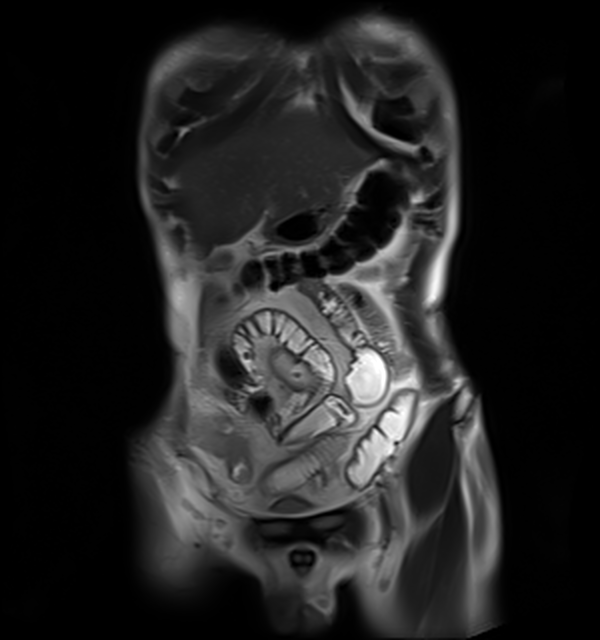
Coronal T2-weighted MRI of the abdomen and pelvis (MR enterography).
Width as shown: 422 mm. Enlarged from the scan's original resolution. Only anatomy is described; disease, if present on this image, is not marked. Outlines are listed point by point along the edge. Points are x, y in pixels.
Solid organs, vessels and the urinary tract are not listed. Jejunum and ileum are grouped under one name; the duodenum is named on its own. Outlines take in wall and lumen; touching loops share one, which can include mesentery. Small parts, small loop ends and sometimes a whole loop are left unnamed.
The slice passes through the stomach, the small intestine on both sides of the midline, the transverse colon on both sides of the midline and the sigmoid colon on the patient's left.
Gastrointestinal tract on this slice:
- Stomach: outline 324,206 337,206 339,215 309,243 280,245 268,241 262,233 266,222 279,222 292,214 317,210
- Small intestine: outline 300,282 323,282 336,292 342,284 349,284 371,298 385,316 393,340 391,377 387,393 377,405 355,408 357,423 345,432 347,447 335,460 335,471 327,483 315,491 302,489 295,495 278,499 260,489 258,480 262,472 308,442 280,445 272,439 263,421 251,413 236,411 222,395 228,384 216,369 216,354 230,343 234,326 252,312 260,308 283,310 331,354 337,370 333,391 347,398 344,374 348,371 352,354 336,337 314,302 298,289, not counting the area inside outline 352,310 357,314 357,317 361,320 361,323 365,326 365,331 364,331 364,330 362,329 359,325 358,325 358,322 356,321 356,318 354,317 354,314 352,313 and outline 264,336 271,336 277,342 277,347 269,352 267,358 269,369 289,388 285,401 279,407 274,405 272,396 266,391 264,374 256,363 254,340; outline 228,438 237,438 245,444 247,457 253,468 253,475 247,483 232,481 228,477 226,462 216,453 220,442
- Transverse colon: outline 386,166 399,166 401,173 415,184 415,189 409,196 409,205 401,212 401,225 391,243 373,259 356,263 347,273 306,277 277,291 268,289 267,273 261,287 238,289 242,287 240,272 246,262 284,252 297,254 319,248 356,201 356,190 366,172
- Sigmoid colon: outline 402,388 413,388 419,396 413,427 399,444 395,455 383,464 371,485 356,491 344,477 344,466 352,455 356,440 374,423 378,412 394,392